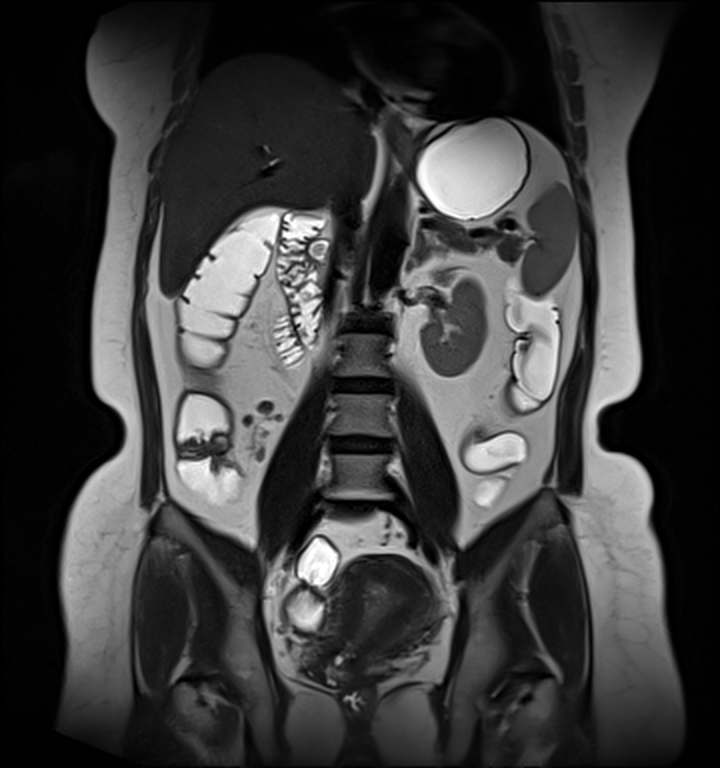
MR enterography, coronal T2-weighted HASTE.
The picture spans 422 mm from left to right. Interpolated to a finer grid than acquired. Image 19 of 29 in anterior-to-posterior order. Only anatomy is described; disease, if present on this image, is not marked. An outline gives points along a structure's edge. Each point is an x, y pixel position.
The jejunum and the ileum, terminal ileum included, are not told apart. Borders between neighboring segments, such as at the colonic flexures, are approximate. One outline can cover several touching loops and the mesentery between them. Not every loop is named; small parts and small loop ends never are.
Seen on this image: the stomach on the patient's left, the duodenum on the patient's right, the small intestine on the patient's right, the cecum on the patient's right, the ascending colon on the patient's right, the descending colon on the patient's left, the sigmoid colon on both sides of the midline and the rectum.
The stomach lies at outline 482,116 511,120 523,130 531,144 531,169 525,187 493,217 481,221 444,217 416,191 410,179 410,160 414,150 444,126.
Duodenum: outline 286,212 315,214 327,220 327,225 305,248 305,257 317,272 317,285 323,292 323,327 311,349 298,339 286,296 274,279 278,222.
The small intestine appears in 2 parts: outline 216,436 227,436 231,447 227,451 210,449 208,444; outline 278,316 287,318 293,337 305,352 305,361 297,367 286,367 276,353 272,324.
The cecum lies at outline 188,442 227,452 243,470 241,493 233,503 214,505 199,491 180,483 174,471 174,448.
The ascending colon occupies outline 262,206 287,206 277,222 275,253 267,273 259,278 249,309 229,340 225,361 213,370 219,380 217,395 233,414 233,431 216,435 207,443 194,445 188,441 174,447 176,410 184,391 184,372 176,363 174,302 194,275 198,262 224,230 244,212.
Descending colon, 2 separate parts: outline 478,426 488,436 492,432 517,430 527,440 527,463 505,477 497,473 474,475 466,469 458,448 466,432; outline 506,276 515,278 528,300 537,302 551,296 561,316 557,389 545,407 534,409 529,415 508,415 502,409 502,392 512,375 510,354 518,337 504,323.
The sigmoid colon lies in 2 separate regions: outline 316,534 333,542 341,561 323,594 327,602 323,629 304,637 282,621 282,598 302,583 294,575 294,558; outline 498,476 509,476 509,485 495,503 478,507 474,501 476,484.
The rectum lies at outline 356,690 373,692 373,705 363,717 350,717 336,699 338,692.